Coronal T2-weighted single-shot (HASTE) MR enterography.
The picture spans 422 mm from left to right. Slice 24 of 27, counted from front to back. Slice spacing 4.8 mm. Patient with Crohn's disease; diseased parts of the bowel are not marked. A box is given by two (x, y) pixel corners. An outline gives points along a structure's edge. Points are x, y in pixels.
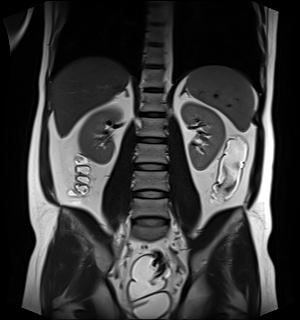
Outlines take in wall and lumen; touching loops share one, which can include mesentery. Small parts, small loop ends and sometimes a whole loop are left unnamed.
This slice shows the ascending colon to the right of the midline, the descending colon to the left of the midline, the sigmoid colon and the rectum.
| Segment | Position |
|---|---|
| ascending colon | box (67, 154)-(91, 201) |
| descending colon | box (210, 134)-(248, 203) |
| sigmoid colon | outline (160, 249) (165, 255) (171, 266) (171, 274) (167, 279) (164, 278) (160, 273) (161, 265) (152, 262) (152, 257) (149, 254) (150, 253) (153, 253) (154, 250) |
| rectum | box (126, 254)-(172, 319) |